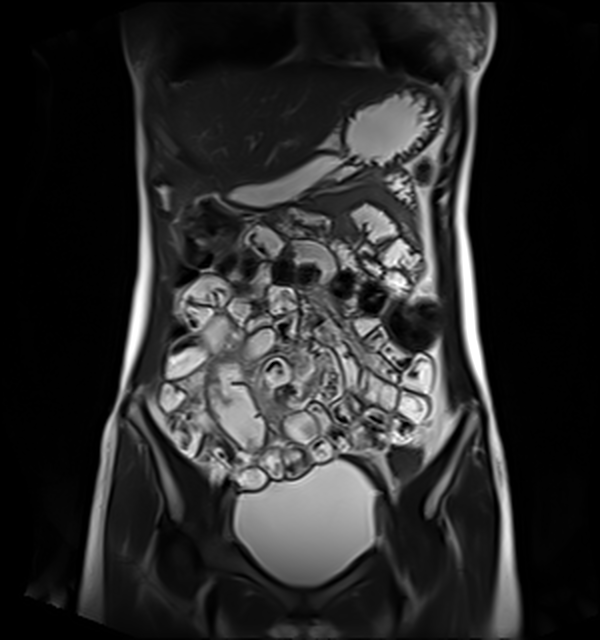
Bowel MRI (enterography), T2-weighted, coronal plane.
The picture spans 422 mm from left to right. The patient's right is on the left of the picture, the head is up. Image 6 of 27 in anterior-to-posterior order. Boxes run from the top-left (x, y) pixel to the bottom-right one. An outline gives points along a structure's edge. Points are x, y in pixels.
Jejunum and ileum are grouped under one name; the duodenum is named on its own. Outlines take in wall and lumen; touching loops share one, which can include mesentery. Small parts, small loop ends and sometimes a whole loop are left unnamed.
Stomach: outline 404,84 429,88 443,108 437,135 411,159 383,169 366,167 343,185 322,185 308,191 295,203 267,211 238,209 222,199 222,194 234,184 279,176 303,164 318,150 337,148 342,143 340,134 344,120 356,106.
The small bowel occupies outline 398,168 407,170 413,180 419,204 417,233 425,271 411,295 387,320 385,329 391,341 397,344 395,349 398,352 431,356 435,364 435,381 429,392 431,415 409,428 411,441 403,447 386,447 373,453 338,453 325,463 312,465 297,479 270,481 261,489 244,489 231,477 217,483 210,481 208,472 184,457 170,441 166,416 156,403 158,388 164,381 162,368 166,354 188,333 186,322 178,317 178,300 182,292 208,272 217,272 224,280 249,280 256,275 256,258 247,251 240,251 246,220 257,220 274,210 293,206 298,200 383,184 386,174, minus the area inside outline 278,260 317,266 321,272 319,285 326,288 330,278 338,270 351,268 357,272 359,283 355,293 349,297 334,295 333,301 337,313 349,322 353,335 367,352 361,359 358,359 350,344 343,339 324,341 324,320 306,297 305,289 292,289 285,281 272,281 270,268, outline 366,282 375,282 387,292 383,307 380,305 375,313 364,311 361,303 358,305 358,290 and outline 272,352 279,355 274,355 261,364 259,383 265,384 265,393 270,398 275,398 291,412 279,427 273,421 266,423 266,418 258,407 258,400 250,391 250,384 244,379 262,356.
The cecum lies at outline 174,318 183,322 187,333 175,343 170,343 166,334 170,331 170,322.
Ascending colon: outline 184,202 193,206 195,231 207,242 211,265 205,271 200,271 195,281 190,281 183,287 174,287 174,262 180,259 180,248 176,245 176,224 180,221 180,206.
The transverse colon lies in 4 separate regions: outline 196,198 213,198 237,214 241,229 233,251 247,252 255,258 257,271 253,277 224,279 218,275 208,242 196,229 192,205; outline 278,260 317,266 321,272 319,285 313,289 292,289 285,281 274,283 270,277 270,268; outline 342,268 351,268 357,272 358,290 366,282 379,284 387,292 383,307 380,305 375,313 364,311 364,306 361,303 358,305 357,289 349,297 332,295 328,282; box (388, 296) to (441, 353).
Descending colon: box (414, 154) to (435, 189).
The sigmoid colon appears in 2 parts: outline 342,454 365,456 368,460 371,460 379,468 381,481 383,482 385,489 382,491 378,487 378,484 373,479 370,479 363,471 354,467 349,461 342,459 340,457; box (384, 444) to (425, 477).